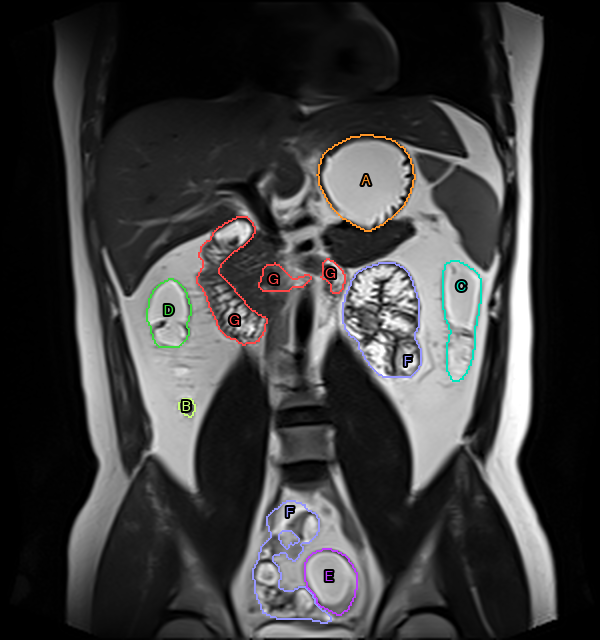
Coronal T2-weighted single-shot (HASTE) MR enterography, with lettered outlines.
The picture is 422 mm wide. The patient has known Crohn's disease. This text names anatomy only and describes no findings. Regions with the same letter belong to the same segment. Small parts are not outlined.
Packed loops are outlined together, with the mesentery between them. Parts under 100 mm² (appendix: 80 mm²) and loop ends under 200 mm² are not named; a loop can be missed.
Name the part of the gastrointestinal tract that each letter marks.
A: stomach
B: appendix
C: descending colon
D: ascending colon
E: sigmoid colon
F: jejunum/ileum
G: duodenum